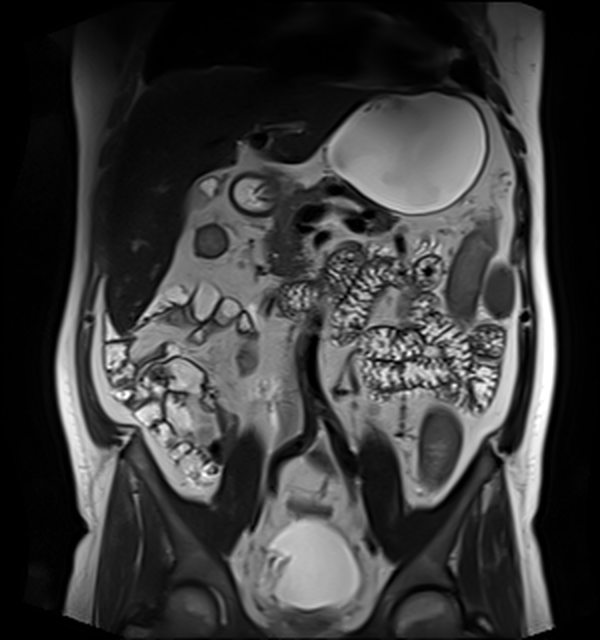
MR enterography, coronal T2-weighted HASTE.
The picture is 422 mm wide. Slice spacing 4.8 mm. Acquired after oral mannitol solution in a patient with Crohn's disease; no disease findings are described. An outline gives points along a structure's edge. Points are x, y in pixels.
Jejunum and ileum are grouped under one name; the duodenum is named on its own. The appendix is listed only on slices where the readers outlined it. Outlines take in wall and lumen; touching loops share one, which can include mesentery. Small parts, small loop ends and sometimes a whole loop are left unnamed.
Seen on this image: the stomach on both sides of the midline, the duodenum on both sides of the midline, the small intestine on both sides of the midline, the ascending colon to the right of the midline, the descending colon to the left of the midline and the sigmoid colon.
{"stomach": "outline 272,174 281,180 281,195 275,203 260,201 254,192; outline 432,88 467,96 477,104 485,118 489,155 477,183 457,203 429,215 402,215 366,201 328,167 324,159 328,136 352,108 378,94 421,92", "duodenum": "outline 242,172 271,174 253,192 260,202 275,204 271,213 248,215 232,205 228,197 228,186 234,176; outline 348,240 355,240 363,246 365,261 333,309 330,298 320,295 313,309 303,319 292,321 283,315 260,313 260,304 268,288 279,288 284,282 315,278 324,258", "small intestine": "outline 108,312 122,334 133,336 127,355 134,362 149,356 166,340 175,342 181,348 182,356 193,360 207,372 209,383 217,390 219,407 237,418 233,451 213,485 198,487 188,481 170,459 168,450 152,437 148,428 127,407 114,399 102,367 102,344 108,345 104,329 104,316, minus the area inside outline 190,396 197,396 199,407 204,412 211,412 217,416 217,425 223,432 221,437 218,437 213,425 208,425 210,418 207,415 200,415 197,418 197,423 203,427 198,427 195,430 197,445 194,443 194,418 186,403; outline 202,280 215,284 224,296 239,300 246,308 252,302 259,304 255,318 255,329 259,332 255,340 259,346 259,359 251,375 244,375 238,365 238,354 248,340 238,335 233,325 214,329 201,345 186,341 193,325 176,327 166,323 161,315 137,329 130,327 140,319 162,284 175,282 191,288; outline 422,234 437,236 447,268 447,277 435,290 439,296 439,311 451,316 466,330 485,322 503,328 505,334 505,347 497,370 497,397 481,415 470,413 463,405 458,407 442,401 427,389 407,395 394,393 387,401 376,403 368,397 368,388 360,372 350,363 352,348 346,345 343,349 336,349 332,345 328,320 368,257 366,242 373,240 380,246 407,250, minus the area inside outline 388,288 395,288 399,292 397,315 401,325 368,327 374,302 and outline 428,346 435,348 437,350 437,355 428,355 426,353 426,348", "ascending colon": "outline 202,224 221,224 227,230 229,247 221,257 206,259 192,253 194,232", "descending colon": "outline 434,404 449,406 463,426 463,451 455,457 432,453 416,441 422,416; outline 482,220 495,222 497,251 485,264 485,275 477,294 477,313 467,321 460,321 450,313 446,303 448,272 456,252 462,247 464,236", "sigmoid colon": "outline 284,498 301,498 331,504 335,508 333,521 326,521 315,513 306,513 299,519 292,519 284,509; outline 416,446 444,458 459,458 441,487 426,489 418,481"}